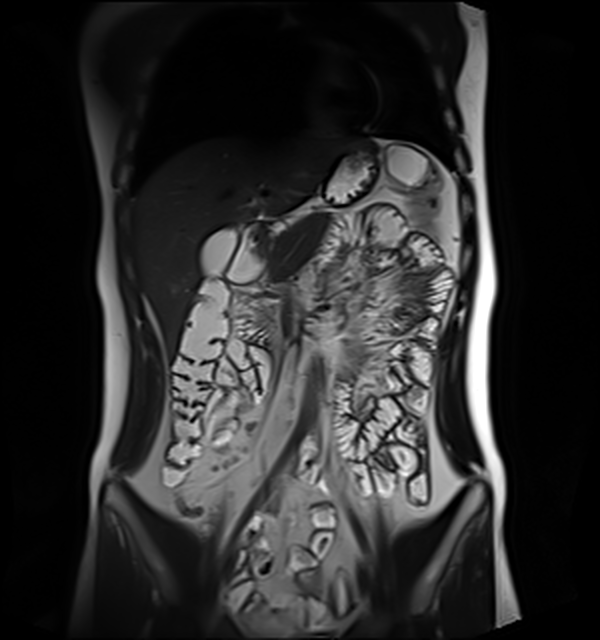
Coronal T2-weighted MRI of the abdomen and pelvis (MR enterography).
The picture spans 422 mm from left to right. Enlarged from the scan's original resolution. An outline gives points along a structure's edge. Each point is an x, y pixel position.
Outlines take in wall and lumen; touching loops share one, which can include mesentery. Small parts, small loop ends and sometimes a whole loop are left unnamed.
This slice shows the stomach, the duodenum on both sides of the midline, the small intestine (jejunum and ileum) on both sides of the midline, the appendix to the right of the midline, the cecum to the right of the midline, the ascending colon to the right of the midline, the transverse colon to the left of the midline, the descending colon to the left of the midline and the sigmoid colon to the left of the midline.
Stomach, 2 separate parts: outline (278, 218) (293, 218) (293, 221) (273, 240) (273, 245) (264, 251) (260, 247) (262, 222); outline (364, 142) (379, 146) (381, 169) (373, 189) (353, 205) (328, 205) (320, 195) (324, 178) (342, 154).
The duodenum appears in 2 parts: outline (252, 220) (261, 220) (259, 247) (267, 252) (265, 273) (251, 285) (230, 285) (224, 281) (224, 270) (238, 247) (240, 230); outline (338, 218) (343, 218) (347, 225) (341, 230) (337, 240) (337, 259) (329, 267) (320, 269) (316, 265) (320, 259) (318, 252) (326, 243) (326, 236).
The small intestine (jejunum and ileum) lies in 5 separate regions: outline (238, 294) (249, 296) (257, 317) (269, 328) (271, 379) (263, 401) (257, 405) (246, 403) (239, 410) (237, 431) (223, 449) (216, 449) (210, 441) (212, 430) (208, 425) (208, 402) (214, 393) (218, 360) (230, 337) (230, 318); outline (316, 502) (331, 502) (337, 512) (335, 539) (319, 566) (319, 597) (327, 606) (325, 621) (321, 629) (300, 631) (289, 639) (260, 637) (252, 633) (242, 618) (232, 613) (224, 603) (238, 549) (236, 532) (250, 512) (257, 510) (261, 514) (263, 537) (269, 542) (273, 565) (267, 575) (255, 578) (255, 587) (270, 604) (277, 604) (284, 596) (302, 591) (286, 565) (286, 558) (292, 546) (308, 545) (314, 529) (310, 521) (310, 506); outline (264, 490) (269, 490) (279, 500) (279, 511) (275, 515) (262, 511) (256, 501) (256, 496); outline (306, 434) (313, 434) (319, 442) (317, 463) (321, 468) (325, 489) (300, 481) (294, 475) (298, 461) (298, 444); outline (374, 202) (389, 202) (397, 206) (412, 230) (423, 232) (437, 242) (445, 254) (445, 263) (455, 276) (441, 316) (437, 349) (433, 352) (429, 405) (421, 416) (415, 448) (417, 469) (402, 477) (393, 495) (387, 499) (377, 495) (362, 497) (358, 493) (348, 464) (336, 449) (332, 429) (332, 390) (336, 376) (349, 370) (357, 378) (353, 388) (354, 404) (359, 404) (368, 394) (383, 396) (388, 393) (384, 385) (384, 372) (390, 359) (388, 350) (394, 342) (406, 337) (390, 331) (390, 316) (404, 299) (400, 289) (402, 272) (396, 269) (387, 275) (370, 275) (357, 251) (342, 257) (338, 253) (338, 240) (348, 225) (343, 217) (333, 222) (325, 243) (320, 247) (334, 216) (357, 212).
The appendix occupies outline (180, 492) (183, 494) (184, 506) (186, 504) (188, 506) (201, 506) (203, 513) (195, 517) (186, 517) (178, 509) (176, 503) (176, 498).
The cecum lies at outline (168, 464) (175, 464) (180, 468) (187, 466) (187, 479) (183, 485) (170, 487) (164, 483) (162, 474).
The ascending colon occupies outline (214, 274) (231, 290) (227, 308) (229, 335) (217, 360) (213, 393) (203, 412) (203, 435) (199, 438) (201, 453) (189, 465) (180, 467) (164, 461) (164, 452) (170, 443) (168, 366) (176, 353) (178, 334) (196, 299) (196, 292) (200, 284).
Transverse colon: outline (388, 144) (409, 144) (431, 158) (429, 177) (419, 189) (398, 193) (390, 187) (384, 169) (384, 148).
Descending colon, 2 separate parts: outline (432, 162) (443, 176) (435, 233) (424, 229) (412, 217) (408, 205) (410, 194) (428, 181); outline (422, 424) (427, 430) (427, 449) (429, 450) (429, 467) (425, 469) (418, 467) (418, 452) (416, 451) (418, 434).
The sigmoid colon lies in 2 separate regions: outline (338, 570) (345, 572) (353, 598) (351, 613) (341, 619) (336, 619) (328, 607) (328, 586); outline (418, 468) (429, 468) (431, 474) (431, 499) (423, 507) (412, 505) (406, 497) (406, 478).